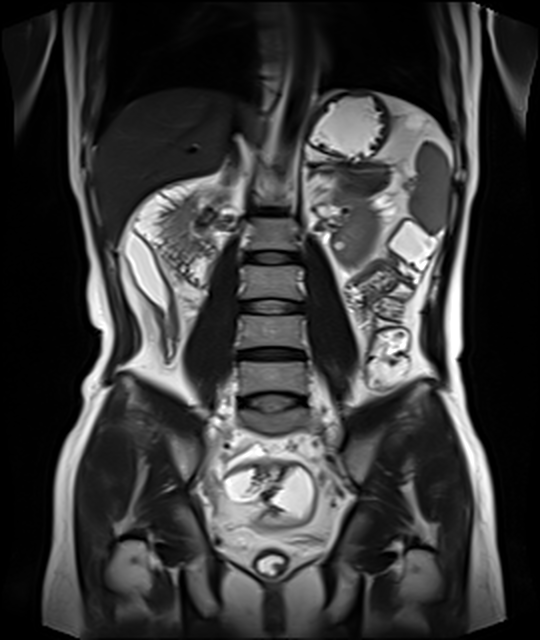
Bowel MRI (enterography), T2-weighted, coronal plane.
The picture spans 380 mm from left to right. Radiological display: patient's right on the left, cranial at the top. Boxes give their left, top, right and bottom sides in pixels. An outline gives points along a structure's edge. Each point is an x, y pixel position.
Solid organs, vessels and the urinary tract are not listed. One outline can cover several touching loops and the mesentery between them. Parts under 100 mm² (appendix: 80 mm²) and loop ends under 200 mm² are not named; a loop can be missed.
The slice passes through the stomach on the patient's left, the duodenum on the patient's right, the small intestine on the patient's left, the cecum on the patient's right, the ascending colon on the patient's right, the descending colon on the patient's left, the sigmoid colon and the rectum.
Stomach: box left=306, top=92, right=391, bottom=163.
The duodenum is seen at outline (184, 182) (195, 182) (195, 193) (167, 218) (165, 231) (169, 241) (184, 254) (193, 254) (204, 240) (217, 246) (217, 255) (203, 289) (180, 279) (154, 248) (132, 229) (132, 222) (146, 200) (168, 186).
The small intestine is seen at outline (382, 256) (393, 258) (399, 281) (389, 293) (384, 293) (371, 302) (367, 321) (362, 321) (346, 305) (344, 284) (350, 276) (361, 272) (372, 260).
Cecum: box left=160, top=328, right=177, bottom=361.
The ascending colon is seen at outline (130, 228) (153, 248) (159, 265) (173, 288) (173, 305) (179, 316) (177, 333) (172, 333) (169, 327) (162, 329) (158, 325) (156, 308) (152, 307) (132, 281) (122, 253) (124, 232).
The descending colon lies at outline (402, 218) (415, 220) (428, 234) (435, 236) (437, 249) (403, 308) (401, 321) (411, 332) (409, 369) (405, 379) (383, 393) (376, 393) (364, 385) (362, 344) (372, 315) (372, 302) (389, 294) (400, 281) (396, 262) (388, 255) (386, 240).
The sigmoid colon lies at box left=220, top=444, right=315, bottom=507.
The rectum appears in 2 parts: box left=252, top=548, right=289, bottom=577; outline (314, 488) (317, 490) (317, 505) (313, 517) (305, 525) (274, 527) (266, 523) (266, 516) (272, 508) (281, 506) (294, 494) (303, 494).